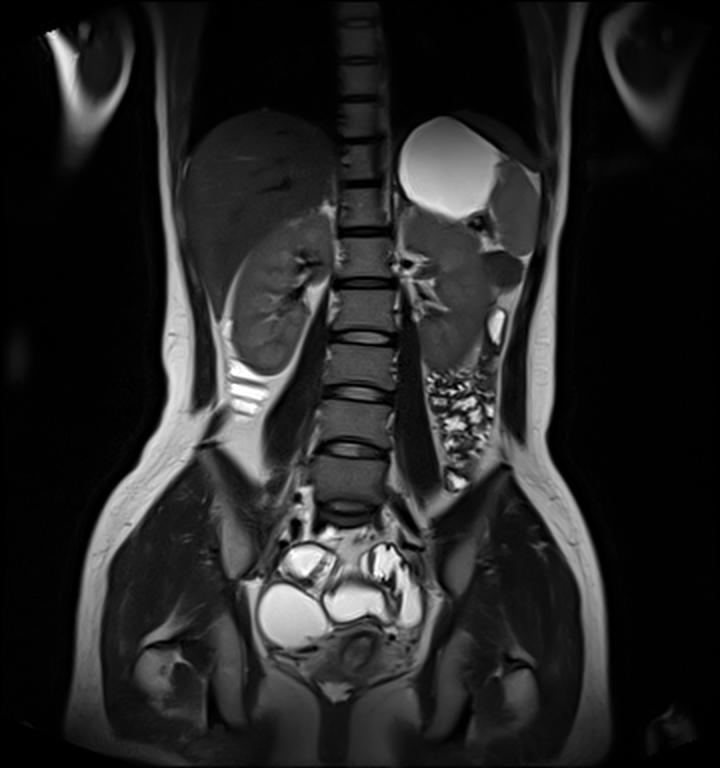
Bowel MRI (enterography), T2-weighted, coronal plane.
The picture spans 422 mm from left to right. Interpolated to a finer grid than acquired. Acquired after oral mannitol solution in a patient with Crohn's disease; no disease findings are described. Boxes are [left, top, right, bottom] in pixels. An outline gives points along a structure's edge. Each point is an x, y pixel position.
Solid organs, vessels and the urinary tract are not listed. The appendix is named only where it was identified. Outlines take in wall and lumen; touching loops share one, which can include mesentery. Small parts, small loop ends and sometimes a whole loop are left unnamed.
Seen on this image: the stomach on the left side, the small intestine on the left side, the ascending colon on the right side, the descending colon on the left side, the sigmoid colon on both sides and the rectum.
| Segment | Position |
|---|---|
| stomach | box [396, 116, 511, 223] |
| small intestine | box [426, 368, 485, 457] |
| ascending colon | outline 226,318 231,320 231,341 239,350 241,361 255,370 267,386 267,397 257,404 247,421 234,419 234,410 224,393 220,324 |
| descending colon | outline 490,308 503,308 507,312 505,345 499,355 491,358 495,366 493,399 497,400 499,417 491,445 485,453 469,469 456,469 452,464 476,443 476,434 486,415 484,400 480,399 482,394 476,390 482,380 488,379 480,371 478,358 |
| sigmoid colon | outline 302,540 315,540 343,560 328,590 344,578 357,578 379,588 387,596 387,603 373,617 356,619 349,625 328,619 322,607 324,592 314,589 305,577 296,579 278,567 284,552; outline 374,542 391,542 409,562 413,579 425,590 425,615 417,629 398,627 392,621 398,611 398,596 392,586 368,579 356,565 358,556; box [444, 466, 469, 491] |
| rectum | box [312, 668, 361, 705] |